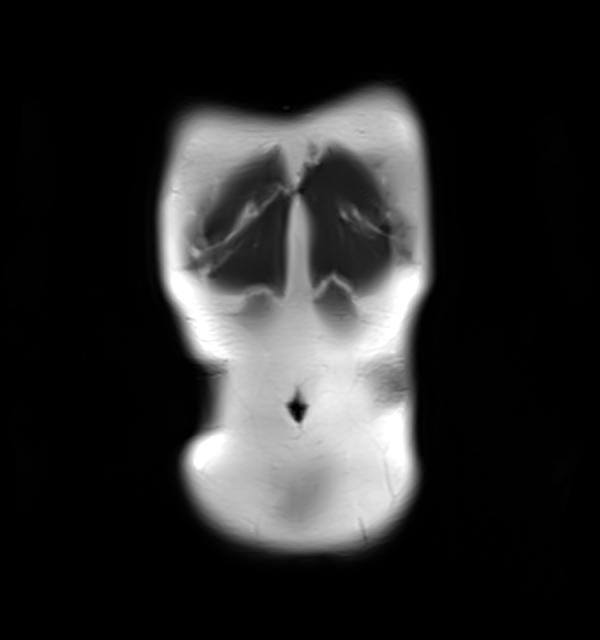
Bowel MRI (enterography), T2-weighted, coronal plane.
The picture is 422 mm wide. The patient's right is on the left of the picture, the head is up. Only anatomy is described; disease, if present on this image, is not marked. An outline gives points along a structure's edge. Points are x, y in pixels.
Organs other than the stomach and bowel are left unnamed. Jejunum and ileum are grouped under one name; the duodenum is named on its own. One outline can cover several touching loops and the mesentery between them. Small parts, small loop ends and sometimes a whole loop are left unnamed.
None of the segments from stomach to rectum is seen here.